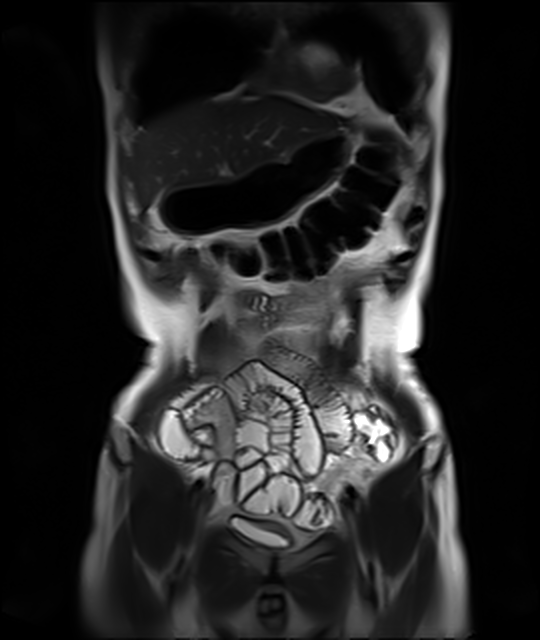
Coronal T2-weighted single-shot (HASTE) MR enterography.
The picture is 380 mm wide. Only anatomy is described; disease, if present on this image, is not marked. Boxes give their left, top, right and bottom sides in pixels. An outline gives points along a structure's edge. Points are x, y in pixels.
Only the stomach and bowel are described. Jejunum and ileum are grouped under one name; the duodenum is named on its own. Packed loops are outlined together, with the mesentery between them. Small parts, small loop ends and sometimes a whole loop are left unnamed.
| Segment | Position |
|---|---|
| stomach | outline (336, 134) (345, 136) (349, 142) (347, 163) (325, 189) (306, 199) (283, 221) (255, 229) (220, 229) (205, 235) (182, 235) (172, 231) (160, 217) (162, 198) (174, 190) (239, 180) (264, 164) (283, 164) (298, 148) |
| small bowel | outline (242, 290) (261, 290) (272, 296) (317, 290) (317, 299) (291, 312) (295, 316) (313, 310) (315, 317) (309, 323) (282, 323) (275, 331) (303, 330) (319, 334) (337, 352) (349, 373) (359, 378) (367, 399) (373, 404) (353, 414) (357, 433) (345, 455) (335, 467) (322, 471) (305, 488) (299, 507) (291, 517) (252, 517) (233, 503) (222, 505) (207, 481) (190, 479) (186, 470) (168, 457) (156, 441) (156, 426) (162, 410) (194, 378) (221, 380) (246, 360) (260, 355) (260, 344) (272, 332) (260, 331) (254, 314) (240, 305) (238, 294), minus the area inside outline (224, 408) (229, 408) (235, 420) (231, 434) (231, 457) (220, 457) (216, 449) (218, 430) (213, 421) (206, 419) (210, 414) |
| transverse colon | box left=210, top=240, right=261, bottom=277; outline (376, 132) (383, 134) (393, 152) (395, 169) (401, 178) (401, 187) (381, 218) (381, 227) (373, 232) (365, 247) (338, 253) (337, 259) (321, 275) (314, 275) (307, 281) (295, 277) (270, 281) (266, 276) (272, 270) (258, 243) (260, 234) (293, 226) (308, 204) (336, 187) (342, 172) (354, 163) (358, 148) (367, 144) |
| sigmoid colon | outline (310, 484) (331, 500) (335, 521) (325, 529) (302, 531) (290, 518) (300, 507) (304, 492); outline (374, 404) (381, 406) (381, 415) (393, 422) (397, 432) (397, 447) (387, 463) (346, 457) (346, 450) (358, 433) (354, 414) |